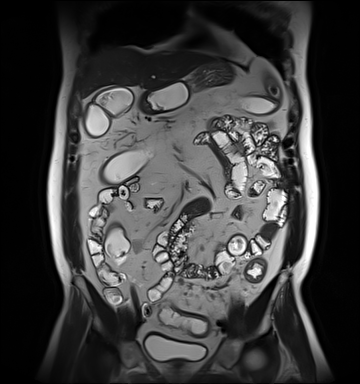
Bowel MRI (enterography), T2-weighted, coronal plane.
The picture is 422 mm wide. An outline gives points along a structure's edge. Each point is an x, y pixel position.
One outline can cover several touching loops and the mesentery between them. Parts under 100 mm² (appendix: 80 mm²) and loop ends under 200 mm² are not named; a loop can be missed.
This slice shows the stomach on both sides, the small bowel on both sides, the transverse colon on both sides and the sigmoid colon.
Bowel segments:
- Stomach: outline (221, 61) (227, 62) (235, 70) (236, 75) (230, 83) (196, 91) (190, 95) (184, 105) (172, 111) (151, 115) (142, 112) (138, 107) (139, 98) (144, 92) (178, 80) (188, 81) (200, 68)
- Small bowel: outline (135, 175) (139, 177) (140, 187) (137, 192) (132, 193) (129, 197) (134, 209) (131, 212) (127, 211) (124, 202) (115, 197) (111, 203) (112, 210) (104, 226) (104, 229) (106, 230) (111, 224) (118, 223) (124, 229) (131, 244) (136, 239) (143, 241) (143, 248) (138, 253) (135, 252) (131, 245) (125, 261) (120, 265) (117, 265) (111, 257) (105, 256) (105, 261) (113, 270) (123, 272) (127, 276) (127, 279) (118, 287) (124, 298) (128, 299) (129, 302) (113, 306) (103, 295) (102, 290) (104, 286) (96, 275) (95, 268) (86, 247) (86, 240) (90, 234) (88, 210) (96, 203) (97, 193) (102, 188) (116, 186); outline (225, 114) (235, 117) (245, 116) (256, 122) (267, 123) (270, 125) (269, 131) (279, 136) (278, 164) (288, 194) (286, 221) (275, 234) (269, 248) (260, 256) (249, 259) (238, 257) (234, 267) (228, 274) (212, 280) (206, 280) (200, 277) (184, 278) (181, 281) (175, 280) (161, 298) (152, 305) (151, 314) (144, 318) (140, 312) (140, 306) (143, 302) (148, 300) (146, 292) (164, 273) (151, 253) (156, 237) (160, 232) (169, 229) (187, 203) (198, 197) (206, 197) (211, 203) (209, 211) (192, 220) (194, 231) (188, 241) (186, 251) (191, 263) (204, 266) (211, 265) (215, 249) (219, 244) (226, 243) (229, 238) (236, 233) (241, 233) (250, 239) (264, 224) (261, 215) (266, 205) (268, 188) (266, 187) (255, 197) (250, 197) (247, 193) (253, 182) (264, 178) (259, 169) (249, 165) (247, 180) (241, 197) (238, 199) (228, 198) (223, 191) (226, 180) (223, 174) (223, 168) (217, 157) (206, 144) (193, 144) (194, 137) (199, 132) (208, 128) (207, 124) (210, 119); outline (147, 197) (162, 198) (162, 207) (157, 212) (154, 212) (152, 210) (146, 208) (143, 202) (144, 198); outline (238, 205) (241, 206) (243, 210) (243, 216) (240, 220) (231, 216) (232, 211)
- Transverse colon: outline (114, 86) (127, 87) (133, 92) (134, 101) (132, 106) (124, 114) (111, 120) (110, 127) (105, 134) (97, 138) (92, 138) (86, 133) (83, 126) (86, 104) (97, 92); outline (130, 149) (147, 149) (153, 153) (153, 155) (137, 173) (128, 179) (118, 184) (101, 182) (99, 179) (99, 169) (105, 161) (115, 153); outline (267, 73) (271, 74) (276, 79) (281, 88) (282, 99) (280, 107) (275, 112) (266, 115) (255, 115) (236, 107) (239, 97) (266, 93) (264, 80)
- Sigmoid colon: outline (165, 302) (169, 302) (176, 310) (180, 312) (195, 313) (207, 317) (210, 322) (209, 333) (205, 337) (197, 338) (181, 329) (168, 327) (162, 324) (158, 319) (157, 314); outline (253, 258) (261, 258) (265, 260) (267, 265) (264, 276) (257, 283) (249, 282) (244, 276) (245, 268)